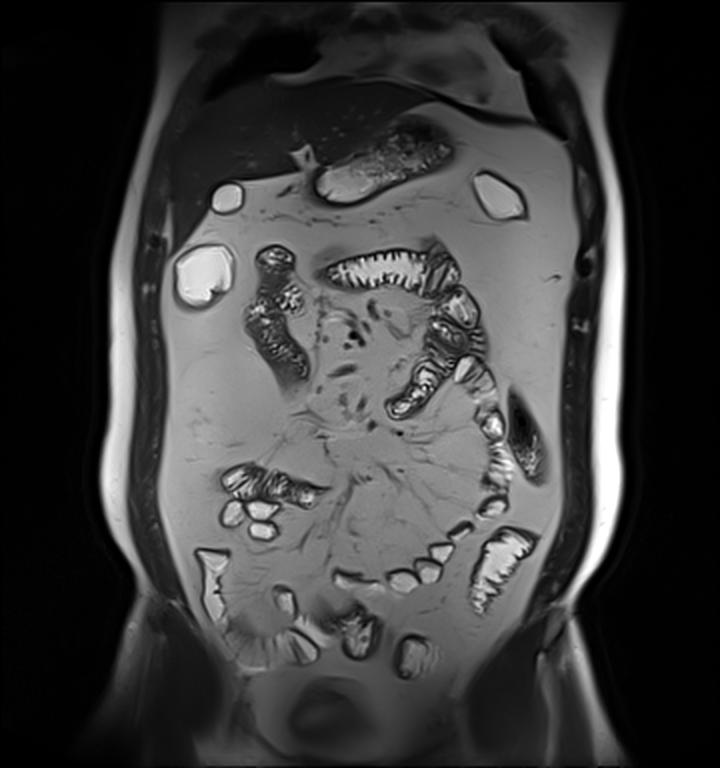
Magnetic resonance enterography at 3 T, coronal T2 HASTE.
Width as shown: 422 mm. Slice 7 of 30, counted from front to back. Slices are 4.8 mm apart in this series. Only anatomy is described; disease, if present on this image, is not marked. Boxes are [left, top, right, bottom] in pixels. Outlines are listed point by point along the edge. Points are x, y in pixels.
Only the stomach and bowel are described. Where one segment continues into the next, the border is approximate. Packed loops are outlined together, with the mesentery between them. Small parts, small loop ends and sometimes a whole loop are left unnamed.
{"stomach": "outline 410,114 427,116 451,134 457,157 447,169 400,183 353,207 336,209 312,199 308,178 318,166 343,158 376,132", "small bowel": "outline 198,546 231,550 231,561 221,576 221,595 227,613 254,634 273,636 290,625 290,618 274,603 272,588 276,584 289,586 295,592 302,614 311,614 320,606 329,606 336,612 347,608 339,619 328,613 321,622 321,627 335,637 321,650 319,659 309,665 278,665 253,675 238,671 220,632 210,623 200,603 202,574 192,555; outline 240,462 255,462 266,470 287,472 292,478 325,486 327,491 307,509 284,503 283,509 275,516 279,537 273,541 254,541 248,535 245,523 235,529 226,529 218,523 218,512 230,497 220,487 218,476 222,470; box [244, 244, 311, 393]; outline 426,236 441,240 455,258 461,272 459,281 477,300 481,325 489,338 487,365 497,382 505,439 517,462 507,492 509,509 493,519 478,521 474,517 476,508 490,493 480,483 490,452 488,440 472,419 474,402 461,385 453,381 442,383 425,407 409,419 392,421 384,411 384,400 402,391 422,355 422,336 432,311 430,302 397,285 365,291 334,289 312,273 312,256 334,244 341,246 341,257 345,258 396,246 415,250; outline 460,520 471,520 475,531 455,542 455,551 443,566 441,579 433,585 420,585 404,595 389,589 372,591 363,585 348,593 332,583 332,572 336,568 361,574 364,580 381,582 388,570 409,568 414,558 423,556 432,542 445,540 446,532", "ascending colon": "box [172, 240, 237, 309]", "transverse colon": "box [470, 170, 529, 221]", "descending colon": "outline 500,524 527,526 537,536 537,545 523,559 518,559 496,539 496,528; outline 508,384 513,384 525,400 547,444 551,475 543,487 530,485 524,479 508,441", "sigmoid colon": "outline 354,600 383,618 384,636 388,630 393,630 398,640 406,634 425,636 437,648 435,665 415,679 400,679 392,669 389,643 367,661 350,661 342,653 336,634 326,631 322,622 328,614 339,620; outline 490,534 523,561 487,611 476,615 468,601 468,578 480,546"}